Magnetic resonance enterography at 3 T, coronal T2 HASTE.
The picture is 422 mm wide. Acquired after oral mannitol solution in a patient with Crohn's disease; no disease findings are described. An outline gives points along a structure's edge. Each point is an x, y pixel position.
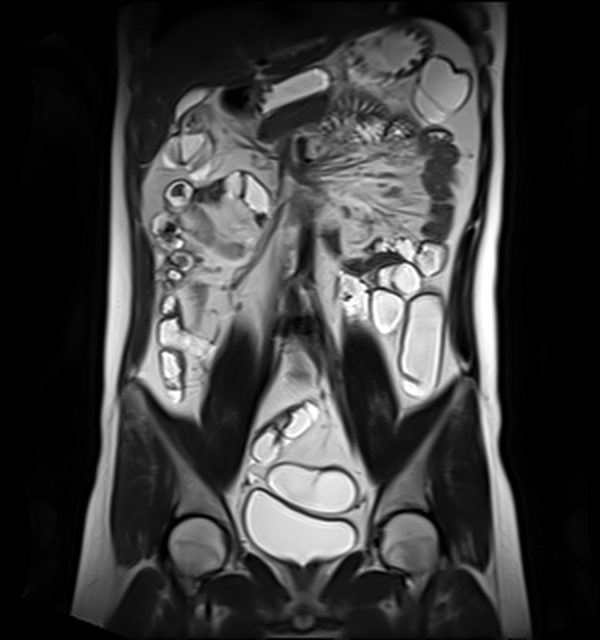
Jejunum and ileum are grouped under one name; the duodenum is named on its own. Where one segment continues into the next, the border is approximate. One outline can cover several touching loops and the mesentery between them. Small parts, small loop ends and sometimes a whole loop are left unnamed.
Bowel segments:
- Stomach: outline 394,22 421,24 433,38 433,49 425,63 395,87 350,83 340,77 327,91 298,99 267,115 242,113 242,94 246,86 263,86 318,64 322,68 330,64 339,66 338,52 358,34
- Duodenum: outline 230,86 245,86 241,94 241,113 228,111 220,101 222,90
- Small intestine: outline 234,170 247,170 267,186 271,194 269,211 265,215 256,215 241,199 229,197 222,197 215,205 202,203 199,207 211,218 220,240 243,244 243,257 239,261 228,263 220,259 187,231 183,232 183,247 166,251 156,243 150,231 150,220 164,207 162,190 168,182 187,178 201,186; outline 166,294 173,294 179,300 183,325 194,336 217,346 203,357 198,357 193,351 188,353 183,350 183,399 177,403 168,395 158,361 160,346 156,339 156,328 162,317 160,306; outline 196,282 207,286 207,303 201,323 192,329 190,324 196,317 196,306 190,299 190,290; outline 308,396 315,400 319,410 313,423 299,437 282,445 277,459 269,465 252,463 250,448 254,436 282,410 299,404; outline 322,224 326,230 335,230 338,226 341,228 339,230 339,249 341,250 339,257 330,255 324,249 326,246 322,241 322,232 320,231; outline 348,88 361,88 373,94 392,114 409,114 420,128 439,126 449,130 459,152 453,168 457,177 449,184 455,205 453,225 445,240 445,267 437,275 426,277 419,293 407,300 403,319 393,333 378,333 369,323 358,325 355,321 348,321 334,295 336,282 344,263 342,260 348,256 367,258 370,254 364,248 374,238 407,236 422,239 420,228 428,219 430,209 430,196 422,185 426,156 403,147 338,141 334,132 340,128 330,114 336,109 338,96
- Ascending colon: outline 156,246 166,252 185,248 199,261 183,275 165,269 156,271
- Transverse colon: outline 198,106 209,106 213,110 209,126 215,140 213,153 219,154 223,161 213,168 213,173 205,181 194,183 188,179 188,172 183,167 164,167 160,154 176,129 178,118; outline 436,54 447,56 458,68 465,68 471,74 471,93 445,121 424,125 412,107 412,94 420,68
- Descending colon: outline 420,292 439,292 443,296 443,359 437,371 400,371 398,358 406,304
- Sigmoid colon: outline 278,462 345,468 359,486 355,507 347,513 316,515 280,499 264,479 266,470; outline 440,364 439,381 427,395 414,397 404,391 404,378 400,372 437,372